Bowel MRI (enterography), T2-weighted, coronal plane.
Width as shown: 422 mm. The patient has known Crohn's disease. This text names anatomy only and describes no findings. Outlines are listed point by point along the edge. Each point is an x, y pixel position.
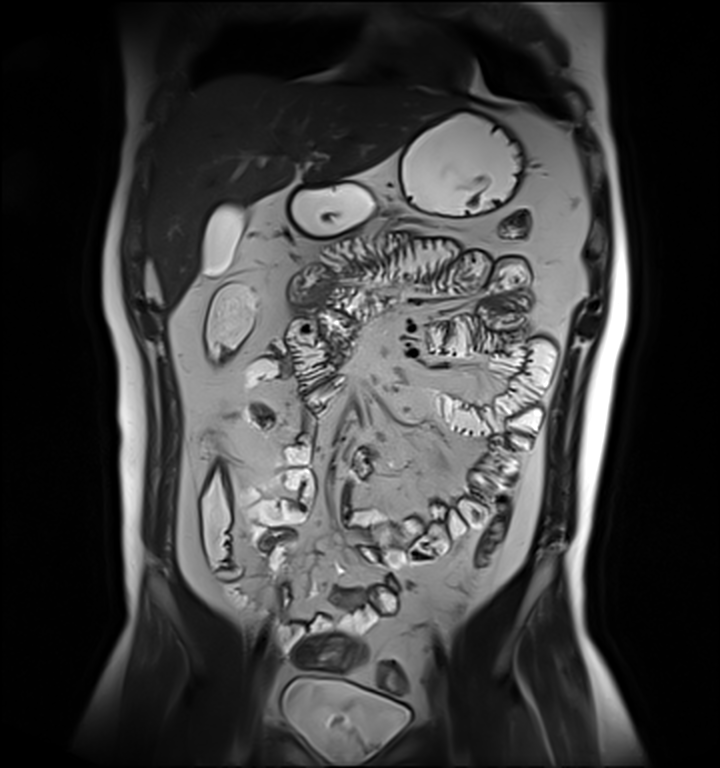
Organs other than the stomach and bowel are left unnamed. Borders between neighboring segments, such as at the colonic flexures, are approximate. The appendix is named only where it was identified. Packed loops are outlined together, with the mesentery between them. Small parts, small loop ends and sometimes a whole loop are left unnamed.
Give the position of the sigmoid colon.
Outline 324,632 347,632 363,640 373,654 371,659 347,673 304,671 296,667 288,657 292,644 304,634; outline 380,660 399,662 409,678 407,695 396,697 376,685 374,676; outline 482,546 495,548 495,551 489,556 489,565 476,571 472,565 472,552.
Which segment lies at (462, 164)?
Stomach.
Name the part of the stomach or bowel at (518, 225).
Transverse colon.
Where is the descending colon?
Outline 502,490 513,496 513,515 505,541 497,547 478,547 476,544 486,524 494,517 496,494.
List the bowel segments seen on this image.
The slice passes through the stomach on both sides, the small bowel on both sides, the ascending colon on the right side, the transverse colon on both sides, the descending colon on the left side and the sigmoid colon on both sides.